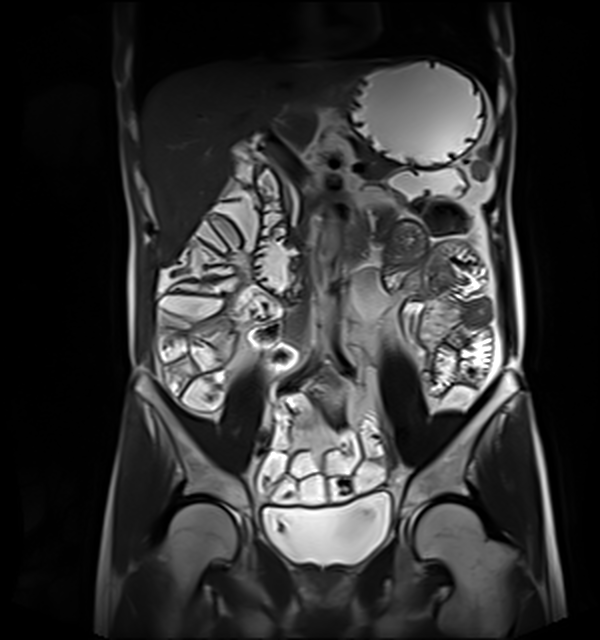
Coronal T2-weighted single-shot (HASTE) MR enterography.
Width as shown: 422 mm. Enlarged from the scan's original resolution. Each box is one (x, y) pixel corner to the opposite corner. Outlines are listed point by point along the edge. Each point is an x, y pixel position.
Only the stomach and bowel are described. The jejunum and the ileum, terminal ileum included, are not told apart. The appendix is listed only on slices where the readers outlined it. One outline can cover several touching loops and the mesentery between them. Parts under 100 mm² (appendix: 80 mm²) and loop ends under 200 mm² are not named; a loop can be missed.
Seen on this image: the stomach to the left of the midline, the duodenum on both sides of the midline, the jejunum/ileum on both sides of the midline, the ascending colon to the right of the midline, the descending colon to the left of the midline and the sigmoid colon.
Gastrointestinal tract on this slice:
- Stomach: box (348, 58) to (487, 169)
- Duodenum: box (250, 164) to (305, 297); outline 360,242 365,242 367,246 367,257 363,265 358,265 347,275 342,275 344,262 352,248
- Jejunum/ileum: outline 250,280 276,298 301,298 283,318 283,339 299,348 301,361 291,371 281,374 279,393 303,394 315,406 315,411 309,415 289,416 289,449 309,448 319,458 326,448 338,445 340,436 336,430 347,428 350,422 359,436 360,420 368,410 373,410 377,414 377,425 385,430 385,437 399,460 399,465 389,468 387,479 373,493 345,505 322,503 319,507 312,507 301,503 276,503 256,491 252,474 262,463 274,433 272,410 268,407 272,372 266,367 264,358 246,343 244,332 247,325 239,328 235,353 225,366 227,387 223,386 223,401 211,413 184,409 164,395 156,359 156,330 167,332 175,328 182,334 188,330 191,332 204,318 221,314 226,307 226,298 240,284 247,284; outline 384,206 391,206 398,214 419,220 430,234 469,242 487,264 487,293 491,298 495,349 491,369 481,381 460,379 439,397 428,393 428,386 422,379 422,366 428,359 428,350 434,349 456,316 449,309 428,313 426,302 417,295 404,295 403,291 386,293 380,279 382,272 378,269 380,252 372,239 380,225 376,208 381,214
- Ascending colon: outline 238,156 255,166 253,181 259,200 259,229 253,249 246,253 240,247 227,258 243,283 225,298 223,311 215,317 204,317 185,333 175,327 158,331 154,319 154,310 158,307 158,272 174,261 176,254 188,243 188,234 214,207 232,177 232,158
- Descending colon: outline 450,164 457,164 469,182 469,189 455,201 471,216 471,229 465,235 442,237 432,233 421,217 406,209 386,182 402,168 439,170
- Sigmoid colon: box (306, 362) to (349, 429); outline 358,266 375,266 381,272 379,279 385,293 397,294 400,302 404,296 417,296 425,302 421,316 421,343 427,350 427,359 423,363 412,355 402,335 396,315 397,303 390,305 371,323 362,323 360,316 352,311 348,305 346,276; box (440, 380) to (479, 409)